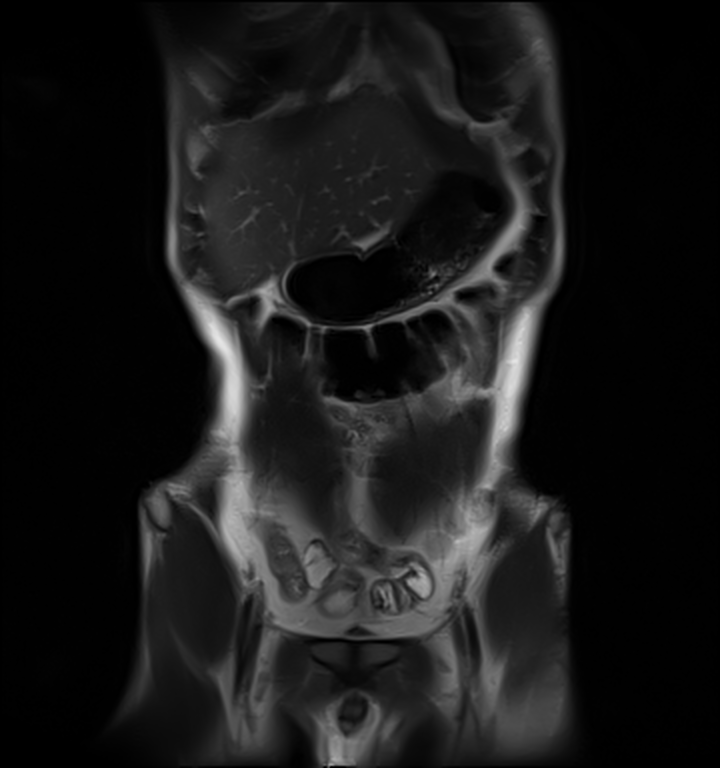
Coronal T2-weighted single-shot (HASTE) MR enterography.
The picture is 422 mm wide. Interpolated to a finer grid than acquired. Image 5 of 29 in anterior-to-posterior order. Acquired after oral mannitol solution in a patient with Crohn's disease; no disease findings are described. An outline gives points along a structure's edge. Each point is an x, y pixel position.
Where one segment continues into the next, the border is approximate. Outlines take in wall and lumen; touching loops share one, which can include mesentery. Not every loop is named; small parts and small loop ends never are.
The stomach occupies outline (478, 154) (489, 156) (497, 166) (513, 196) (513, 215) (461, 277) (427, 301) (361, 325) (316, 323) (288, 301) (282, 291) (282, 276) (296, 260) (334, 248) (371, 248) (406, 219) (438, 172).
The small intestine occupies outline (276, 534) (285, 536) (298, 552) (312, 540) (323, 540) (335, 548) (342, 538) (355, 534) (368, 546) (419, 556) (433, 574) (433, 593) (409, 611) (391, 617) (378, 615) (372, 611) (366, 592) (386, 572) (364, 571) (344, 559) (337, 569) (357, 572) (361, 582) (357, 605) (347, 615) (326, 615) (316, 603) (317, 591) (310, 591) (301, 601) (286, 601) (278, 591) (268, 561) (268, 542).
The transverse colon lies in 2 separate regions: outline (434, 308) (457, 310) (469, 322) (469, 335) (461, 338) (461, 355) (442, 353) (445, 369) (435, 381) (419, 391) (406, 391) (387, 399) (346, 401) (326, 395) (318, 358) (312, 350) (306, 345) (301, 353) (282, 353) (270, 345) (264, 333) (266, 320) (272, 314) (287, 314) (312, 330) (369, 330) (378, 322) (401, 322); outline (480, 280) (491, 280) (499, 290) (491, 307) (472, 309) (456, 303) (456, 290).